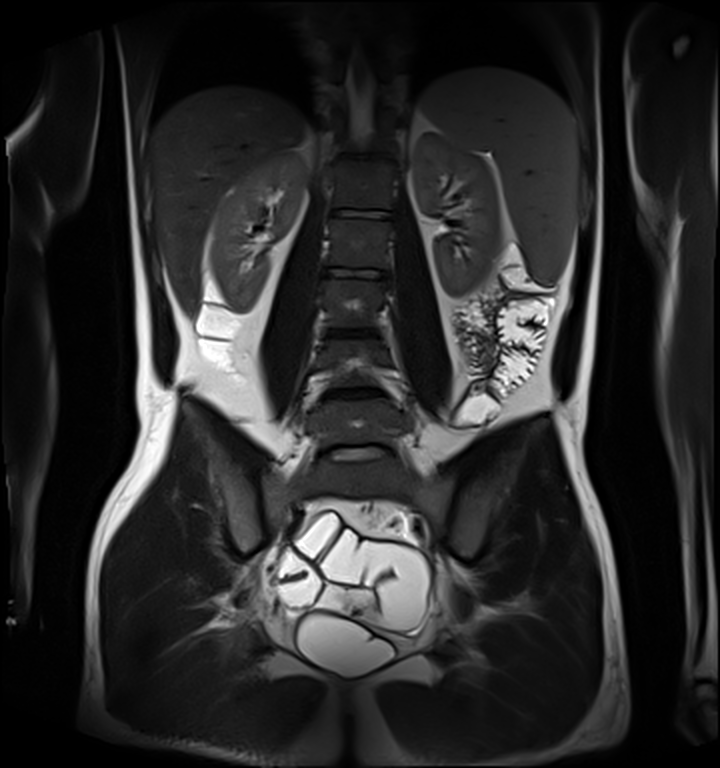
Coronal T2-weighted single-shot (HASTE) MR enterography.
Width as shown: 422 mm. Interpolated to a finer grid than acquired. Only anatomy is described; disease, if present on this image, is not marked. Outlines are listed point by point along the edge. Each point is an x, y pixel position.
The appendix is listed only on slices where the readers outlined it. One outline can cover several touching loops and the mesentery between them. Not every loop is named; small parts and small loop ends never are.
The slice passes through the small intestine on both sides of the midline, the ascending colon on the patient's right, the descending colon on the patient's left, the sigmoid colon and the rectum.
The small intestine lies in 3 separate regions: outline (284, 542) (303, 552) (321, 574) (319, 599) (303, 611) (286, 607) (276, 591) (276, 558); outline (392, 510) (401, 510) (405, 521) (419, 528) (421, 535) (417, 541) (410, 541) (390, 531) (389, 527) (382, 527) (382, 518) (389, 516); outline (522, 288) (533, 290) (536, 300) (549, 302) (551, 337) (535, 377) (513, 393) (498, 397) (488, 381) (491, 367) (483, 375) (468, 375) (452, 327) (452, 314) (482, 294) (497, 292) (497, 303) (501, 304), minus the area inside outline (494, 352) (496, 356) (499, 356) (499, 363) (497, 365) (494, 365).
The ascending colon is seen at outline (206, 286) (213, 286) (239, 318) (239, 329) (231, 344) (231, 359) (239, 374) (237, 381) (222, 377) (196, 351) (192, 322).
The descending colon lies in 2 separate regions: outline (472, 378) (487, 378) (493, 395) (501, 398) (497, 415) (481, 429) (472, 427) (466, 410) (460, 407) (460, 394); outline (508, 242) (519, 246) (527, 269) (536, 282) (557, 290) (553, 305) (529, 287) (512, 293) (498, 285) (498, 262).
Sigmoid colon, 2 separate parts: outline (322, 510) (339, 516) (366, 540) (407, 540) (423, 552) (431, 572) (431, 593) (427, 621) (421, 629) (398, 631) (380, 625) (384, 606) (371, 585) (340, 587) (326, 579) (320, 566) (292, 541) (294, 528) (308, 514); outline (456, 406) (459, 406) (467, 416) (471, 429) (454, 429) (448, 423) (450, 414).
Rectum: outline (352, 592) (373, 594) (381, 602) (383, 615) (375, 623) (366, 621) (361, 627) (391, 640) (397, 657) (387, 667) (361, 679) (342, 679) (312, 667) (294, 647) (292, 630) (302, 614) (316, 608) (331, 608) (341, 616) (342, 600).